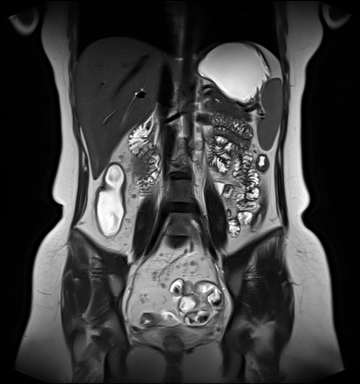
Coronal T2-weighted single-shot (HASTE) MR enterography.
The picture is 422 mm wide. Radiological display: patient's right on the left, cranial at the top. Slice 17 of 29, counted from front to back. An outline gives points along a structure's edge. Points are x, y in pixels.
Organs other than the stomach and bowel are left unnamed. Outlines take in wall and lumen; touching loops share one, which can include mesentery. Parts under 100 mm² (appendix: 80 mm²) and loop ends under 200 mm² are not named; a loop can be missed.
Seen on this image: the stomach to the left of the midline, the duodenum to the right of the midline, the jejunum/ileum, the ascending colon to the right of the midline, the transverse colon to the right of the midline, the descending colon to the left of the midline, the sigmoid colon to the right of the midline and the rectum.
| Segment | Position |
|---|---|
| stomach | outline 231,40 248,41 255,44 261,50 271,71 268,81 248,106 227,99 211,81 203,78 195,69 196,61 211,46 221,41 |
| duodenum | outline 151,113 154,114 154,120 147,139 154,146 155,150 161,154 159,161 161,170 151,191 144,199 140,199 137,193 137,181 147,172 147,169 142,159 129,151 126,138 |
| jejunum/ileum | outline 177,278 190,281 192,285 199,280 208,280 215,283 224,292 224,306 211,320 200,327 183,325 172,318 164,319 160,315 160,311 164,308 171,310 175,315 177,314 178,304 172,300 173,294 167,290 169,285; outline 217,113 236,117 248,124 253,130 253,140 248,150 253,155 251,166 259,177 259,184 257,186 259,196 254,200 258,203 259,208 252,213 252,218 247,224 240,226 240,232 237,237 231,237 227,233 228,224 226,222 228,219 237,215 236,202 232,199 231,194 228,197 219,195 214,189 212,182 220,181 224,184 234,186 239,184 239,181 234,178 231,168 222,175 210,167 205,153 205,138 202,126 210,124 210,116 |
| ascending colon | outline 99,186 125,188 126,211 120,230 115,236 106,237 98,230 96,225 95,192 |
| transverse colon | outline 112,162 121,164 125,173 125,187 106,187 102,185 105,169 |
| descending colon | outline 263,190 265,193 267,212 263,219 263,222 255,230 252,231 249,223 252,220 254,214 260,208 260,201 262,197 261,192; outline 260,154 265,154 268,158 268,167 263,173 256,168 256,160 |
| sigmoid colon | outline 144,313 151,313 153,316 155,315 157,317 160,317 160,319 153,325 141,325 140,320 |
| rectum | outline 171,336 178,337 183,344 183,347 179,350 171,350 163,346 162,343 165,338 |